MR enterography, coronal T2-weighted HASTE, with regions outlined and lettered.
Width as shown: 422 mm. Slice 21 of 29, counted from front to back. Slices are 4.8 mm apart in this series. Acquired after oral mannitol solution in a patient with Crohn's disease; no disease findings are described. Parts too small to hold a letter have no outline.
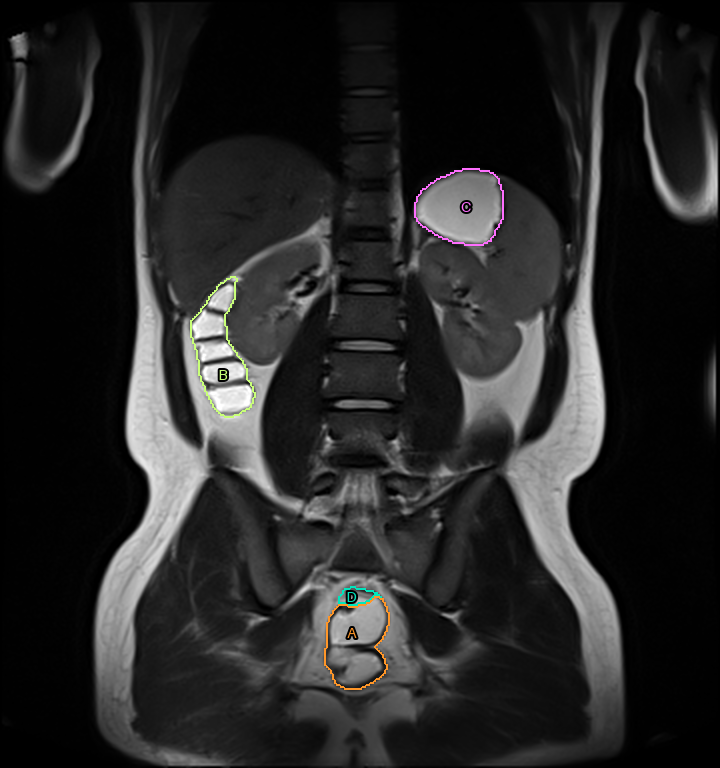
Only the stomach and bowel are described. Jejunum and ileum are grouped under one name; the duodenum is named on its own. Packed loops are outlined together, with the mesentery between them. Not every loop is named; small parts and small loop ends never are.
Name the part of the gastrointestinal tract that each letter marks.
A: rectum
B: ascending colon
C: stomach
D: sigmoid colon